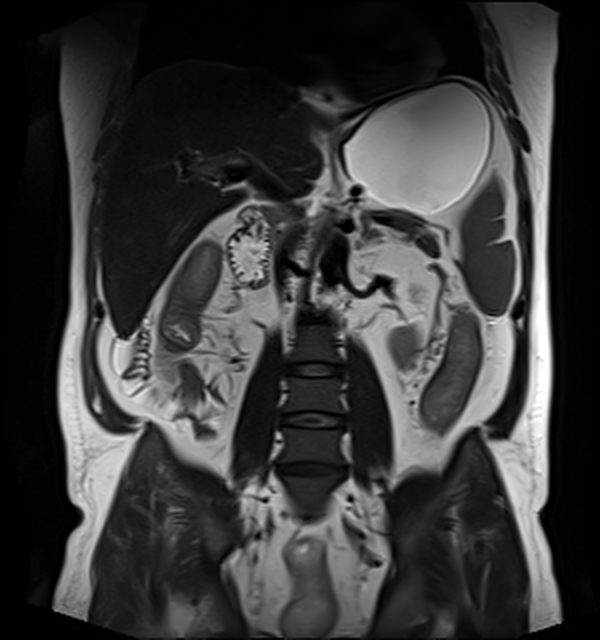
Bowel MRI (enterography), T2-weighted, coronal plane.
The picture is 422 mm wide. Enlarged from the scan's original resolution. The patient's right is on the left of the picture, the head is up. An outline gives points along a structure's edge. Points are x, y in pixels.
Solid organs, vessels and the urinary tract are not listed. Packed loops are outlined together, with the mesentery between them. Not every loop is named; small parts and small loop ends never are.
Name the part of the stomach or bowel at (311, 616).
Rectum.
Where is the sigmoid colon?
Outline (296, 536) (315, 536) (327, 542) (327, 559) (312, 557) (303, 563) (290, 563) (284, 569) (282, 550).
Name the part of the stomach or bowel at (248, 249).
Duodenum.
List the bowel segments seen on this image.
The slice passes through the stomach on the left side, the duodenum on the right side, the small intestine (jejunum and ileum) on the right side, the cecum on the right side, the ascending colon on the right side, the descending colon on the left side, the sigmoid colon and the rectum.